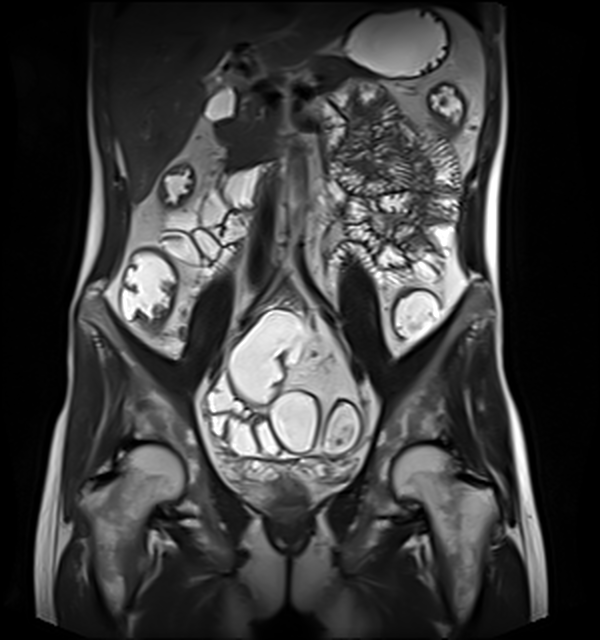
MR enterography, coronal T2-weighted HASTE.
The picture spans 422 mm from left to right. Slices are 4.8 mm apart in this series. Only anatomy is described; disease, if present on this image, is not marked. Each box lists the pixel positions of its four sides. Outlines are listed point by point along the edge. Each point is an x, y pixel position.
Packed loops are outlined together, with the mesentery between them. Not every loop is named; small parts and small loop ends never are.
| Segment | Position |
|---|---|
| stomach | box left=342, top=6, right=451, bottom=79 |
| duodenum | box left=204, top=86, right=239, bottom=121; outline (266, 160) (275, 160) (281, 167) (277, 173) (261, 180) (257, 207) (253, 211) (244, 211) (226, 203) (216, 189) (218, 176) (224, 170) (247, 168); outline (322, 106) (335, 108) (345, 118) (345, 133) (335, 154) (337, 171) (333, 175) (328, 173) (330, 162) (326, 153) (326, 122) (322, 117) |
| small intestine (jejunum and ileum) | outline (212, 188) (234, 210) (249, 212) (251, 223) (247, 237) (231, 263) (206, 277) (199, 267) (184, 263) (164, 251) (160, 247) (160, 236) (168, 214) (193, 208); outline (222, 372) (227, 374) (233, 393) (244, 404) (255, 408) (269, 424) (281, 448) (277, 457) (240, 457) (212, 435) (204, 398); box left=324, top=80, right=461, bottom=287 |
| cecum | outline (156, 310) (163, 310) (165, 321) (159, 335) (152, 335) (136, 323) (136, 314) (149, 320) |
| ascending colon | box left=118, top=244, right=179, bottom=321; box left=156, top=162, right=197, bottom=209 |
| transverse colon | box left=426, top=82, right=467, bottom=117 |
| descending colon | box left=390, top=288, right=441, bottom=339; outline (466, 106) (465, 123) (459, 133) (451, 139) (442, 135) (434, 118) (459, 116) |
| sigmoid colon | outline (274, 308) (297, 314) (305, 328) (301, 355) (287, 370) (283, 389) (299, 388) (317, 396) (322, 418) (338, 398) (353, 402) (361, 414) (363, 433) (357, 445) (339, 457) (326, 455) (320, 449) (319, 441) (309, 453) (286, 453) (264, 417) (264, 410) (244, 403) (230, 385) (228, 360) (234, 340) (258, 316) |
| rectum | box left=268, top=472, right=309, bottom=523 |